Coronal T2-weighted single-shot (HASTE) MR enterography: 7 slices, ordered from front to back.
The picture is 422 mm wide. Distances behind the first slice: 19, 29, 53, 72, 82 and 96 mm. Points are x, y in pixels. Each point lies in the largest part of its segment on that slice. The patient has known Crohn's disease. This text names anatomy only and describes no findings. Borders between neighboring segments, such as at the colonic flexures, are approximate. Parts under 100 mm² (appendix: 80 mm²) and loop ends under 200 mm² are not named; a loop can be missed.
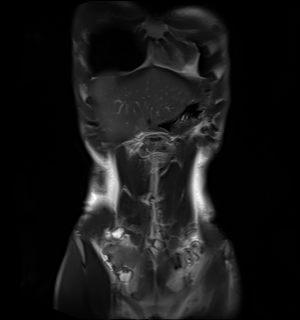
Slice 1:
Stomach (192, 115), small intestine (jejunum and ileum) (117, 234), cecum (123, 275), sigmoid colon (179, 261).
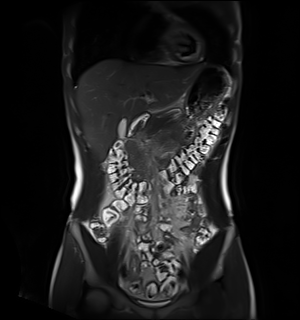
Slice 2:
Stomach (205, 95), duodenum (137, 124), small intestine (jejunum and ileum) (105, 215), ascending colon (99, 228), transverse colon (182, 164), sigmoid colon (167, 283).
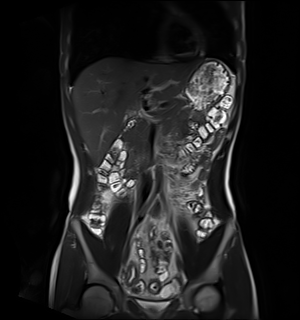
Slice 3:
Stomach (211, 80), duodenum (140, 163), small intestine (jejunum and ileum) (200, 193), ascending colon (96, 219), transverse colon (217, 116), sigmoid colon (171, 289).
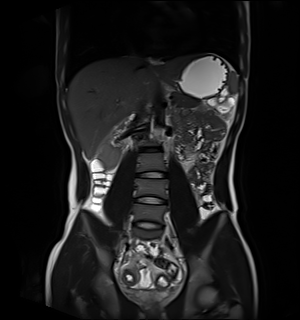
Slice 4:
Stomach (204, 77), duodenum (127, 122), small intestine (jejunum and ileum) (201, 187), ascending colon (102, 178), descending colon (223, 103), sigmoid colon (175, 274).
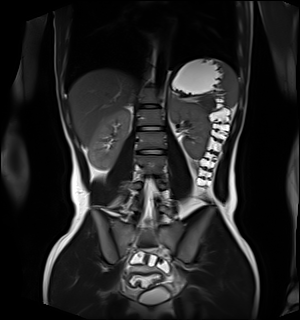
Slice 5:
Stomach (199, 76), small intestine (jejunum and ileum) (144, 280), descending colon (220, 118), sigmoid colon (142, 257), rectum (156, 295).
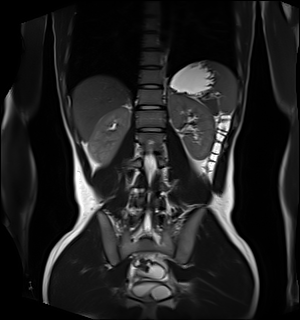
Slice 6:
Stomach (194, 79), small intestine (jejunum and ileum) (135, 279), descending colon (224, 122), sigmoid colon (142, 263), rectum (157, 290).
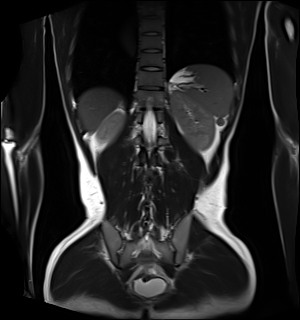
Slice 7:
Stomach (185, 78), rectum (148, 285).
In order along the tract: stomach (slices 1, 2, 3, 4, 5, 6 and 7); duodenum (slices 2, 3 and 4); small intestine (jejunum and ileum) (slices 1, 2, 3, 4, 5 and 6); cecum (slice 1); ascending colon (slices 2, 3 and 4); transverse colon (slices 2 and 3); descending colon (slices 4, 5 and 6); sigmoid colon (slices 1, 2, 3, 4, 5 and 6); rectum (slices 5, 6 and 7).